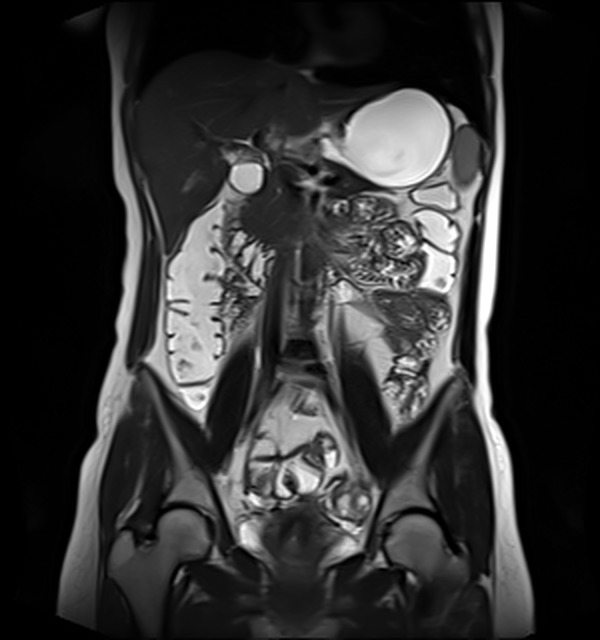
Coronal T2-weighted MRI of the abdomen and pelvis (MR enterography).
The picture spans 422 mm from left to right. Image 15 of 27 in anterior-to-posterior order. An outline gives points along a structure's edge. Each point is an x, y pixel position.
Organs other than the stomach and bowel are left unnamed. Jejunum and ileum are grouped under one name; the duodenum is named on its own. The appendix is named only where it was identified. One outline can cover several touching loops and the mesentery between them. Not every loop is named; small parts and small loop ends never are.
Seen on this image: the stomach, the duodenum on both sides, the small intestine (jejunum and ileum) on both sides, the ascending colon on the right side, the transverse colon on the left side, the descending colon on the left side and the sigmoid colon on the left side.
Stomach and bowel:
- Stomach: outline 404,86 431,92 445,104 453,118 453,141 437,175 417,187 382,191 343,165 320,155 316,140 335,132 348,112 370,98
- Duodenum: outline 228,210 235,210 244,228 275,244 279,250 263,289 254,285 224,251 222,234; outline 246,158 259,158 267,170 265,187 255,195 240,195 226,181 228,168 236,160; outline 310,248 317,248 321,257 328,264 331,264 337,276 335,281 331,283 322,281 320,272 310,265 308,259; outline 340,196 351,200 351,213 343,227 338,229 328,223 324,206 328,200
- Small intestine (jejunum and ileum): outline 226,268 237,270 248,282 261,290 261,295 251,310 247,327 235,335 228,333 228,328 224,325; outline 318,432 333,434 337,440 335,447 341,452 339,465 319,466 325,474 323,483 313,493 294,495 285,501 270,497 259,507 252,505 244,491 244,464 252,451 254,438 273,438 279,446 277,455 283,456 297,450 304,442 313,442; outline 358,194 385,196 395,202 397,217 409,222 419,236 423,271 417,287 447,296 453,323 447,331 439,332 439,345 431,361 423,353 421,357 396,357 382,337 384,318 377,311 366,313 349,303 336,303 324,295 324,284 331,284 338,277 332,266 342,271 346,254 340,242 350,227 350,198
- Ascending colon: outline 218,200 223,200 225,206 219,248 225,260 225,351 211,380 207,403 201,409 192,409 172,381 166,365 162,331 164,268 192,218
- Transverse colon: outline 436,182 449,182 459,196 459,207 447,214 461,230 461,243 455,254 455,281 447,293 418,287 424,271 424,256 420,251 420,236 410,217 418,206 408,194 418,186
- Descending colon: outline 422,354 431,362 427,370 427,395 419,409 408,411 380,391 380,384 388,375 394,356 421,358
- Sigmoid colon: outline 340,472 349,474 349,479 345,482 343,489 335,495 326,493 324,489 326,482